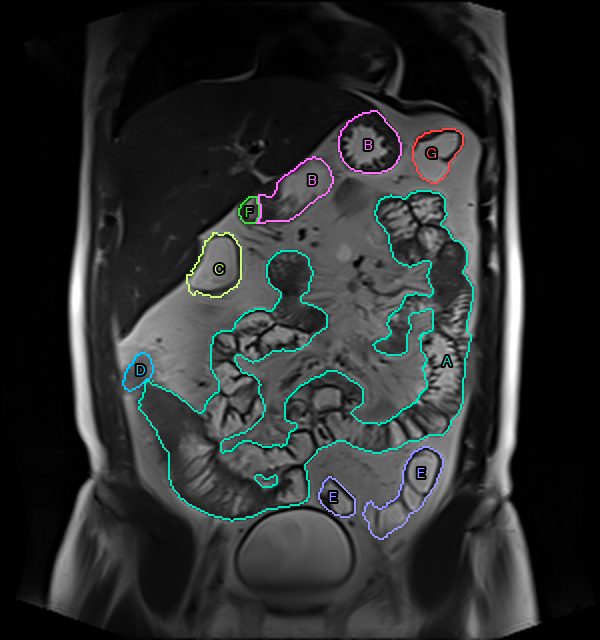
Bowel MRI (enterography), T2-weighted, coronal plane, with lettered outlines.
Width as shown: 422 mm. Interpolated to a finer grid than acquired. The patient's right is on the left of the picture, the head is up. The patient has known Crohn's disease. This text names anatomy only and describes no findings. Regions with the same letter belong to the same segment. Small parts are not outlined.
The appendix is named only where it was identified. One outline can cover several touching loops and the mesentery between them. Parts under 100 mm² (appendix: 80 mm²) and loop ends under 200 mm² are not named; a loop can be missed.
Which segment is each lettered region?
A: small bowel
B: stomach
C: ascending colon
D: cecum
E: sigmoid colon
F: duodenum
G: transverse colon